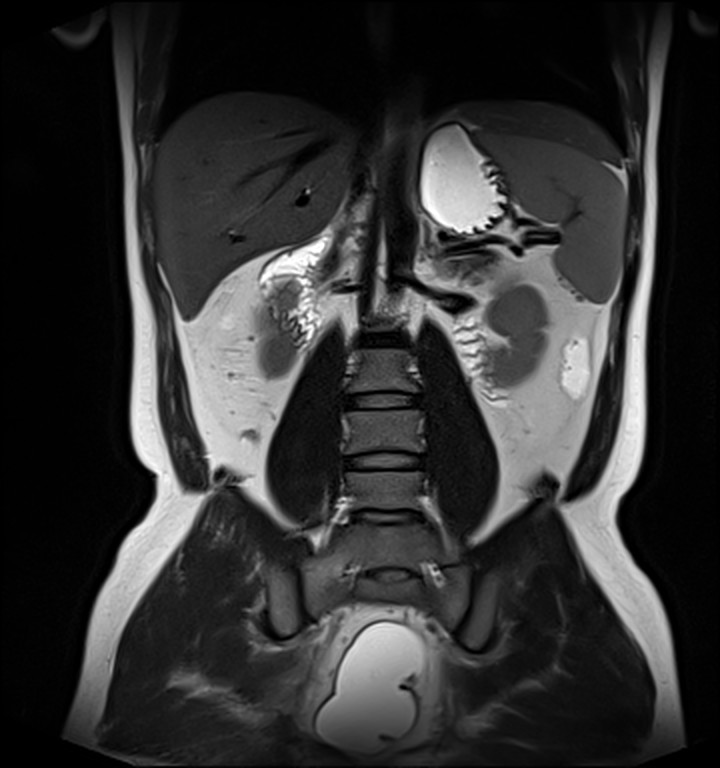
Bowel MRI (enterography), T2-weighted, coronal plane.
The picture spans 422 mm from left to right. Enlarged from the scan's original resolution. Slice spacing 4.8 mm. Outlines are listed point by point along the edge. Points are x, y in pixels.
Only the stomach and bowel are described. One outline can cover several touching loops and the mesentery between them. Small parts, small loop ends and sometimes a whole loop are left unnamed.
This slice shows the stomach on the left side, the duodenum on the right side, the small intestine on the left side, the descending colon on the left side, the sigmoid colon and the rectum.
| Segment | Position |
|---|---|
| stomach | outline 450,120 463,124 497,162 507,186 507,215 483,233 450,233 436,225 418,205 416,166 420,146 436,126 |
| duodenum | outline 324,232 331,234 333,245 313,274 321,327 298,355 274,325 260,293 258,272 278,252 305,244 |
| small intestine | outline 470,316 485,334 487,344 483,367 477,375 468,375 460,365 452,339 454,326 |
| descending colon | outline 580,336 587,338 591,346 591,381 587,393 574,401 560,385 562,348 568,340 |
| sigmoid colon | outline 374,620 405,622 425,636 431,652 431,665 427,677 419,685 404,685 376,657 373,647 352,639 362,626 |
| rectum | outline 352,640 369,646 375,657 419,696 419,715 413,729 375,757 346,755 318,739 312,729 314,712 328,697 338,660 |